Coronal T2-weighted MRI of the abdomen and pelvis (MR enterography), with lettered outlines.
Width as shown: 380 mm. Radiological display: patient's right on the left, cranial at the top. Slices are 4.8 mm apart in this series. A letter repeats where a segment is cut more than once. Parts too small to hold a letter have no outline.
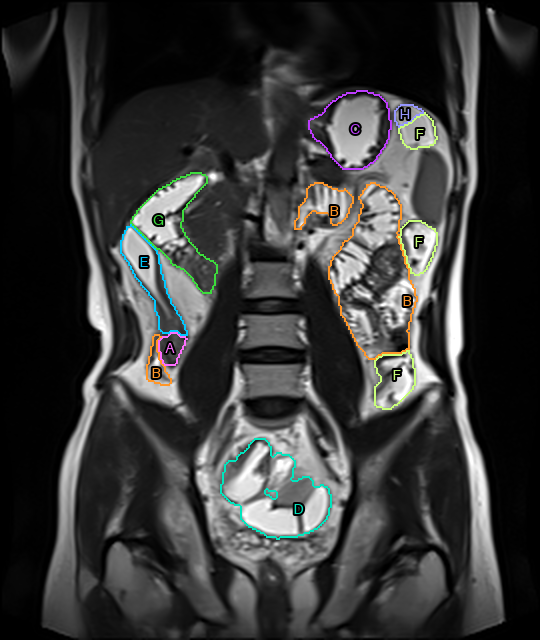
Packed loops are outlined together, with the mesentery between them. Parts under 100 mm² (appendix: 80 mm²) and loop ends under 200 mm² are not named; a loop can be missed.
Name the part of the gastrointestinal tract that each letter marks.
A: cecum
B: small intestine
C: stomach
D: sigmoid colon
E: ascending colon
F: descending colon
G: duodenum
H: transverse colon